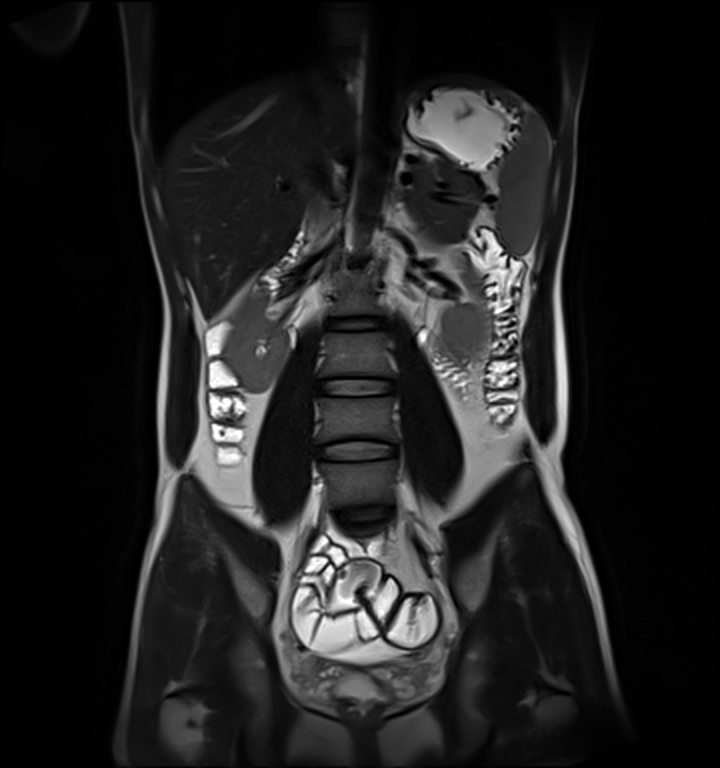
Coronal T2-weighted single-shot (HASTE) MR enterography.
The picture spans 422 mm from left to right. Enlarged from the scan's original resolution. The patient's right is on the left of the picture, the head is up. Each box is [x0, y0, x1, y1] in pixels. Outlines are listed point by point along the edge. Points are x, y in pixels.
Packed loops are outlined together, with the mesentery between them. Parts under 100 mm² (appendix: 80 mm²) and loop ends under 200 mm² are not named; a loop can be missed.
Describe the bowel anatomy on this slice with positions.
The slice passes through the stomach on the left side, the duodenum on the right side, the small intestine (jejunum and ileum) on both sides, the ascending colon on the right side, the transverse colon on the left side, the descending colon on the left side, the sigmoid colon and the rectum.
Stomach: box [402, 78, 525, 175].
The duodenum occupies outline 298,228 307,230 307,245 283,280 279,292 280,298 291,296 295,301 287,313 270,319 264,313 270,296 267,291 254,291 252,282 264,268 280,259.
The small intestine (jejunum and ileum) appears in 2 parts: outline 328,526 352,540 379,540 381,545 373,555 352,557 335,570 323,596 325,615 337,618 363,608 382,640 409,650 411,655 384,659 375,667 358,667 308,649 292,631 290,598 300,564 310,540; box [432, 352, 471, 397].
Ascending colon: box [204, 320, 247, 467].
The transverse colon lies at outline 472,226 489,226 495,232 495,239 489,243 472,241 471,247 464,249 462,244 468,241 468,230.
The descending colon lies at outline 496,234 501,245 527,266 521,297 515,308 517,355 521,360 519,403 513,423 507,429 500,429 490,421 486,396 482,391 482,372 490,355 494,308 488,309 486,305 486,286 468,255 472,242 489,244 496,239.
The sigmoid colon is seen at outline 374,560 401,582 404,592 429,592 437,598 443,625 433,643 413,651 394,645 382,639 372,616 363,607 356,607 356,586 368,577.
The rectum lies in 2 separate regions: outline 360,556 373,558 373,565 367,577 355,586 357,611 330,613 324,601 326,588 344,562; box [332, 668, 391, 717].